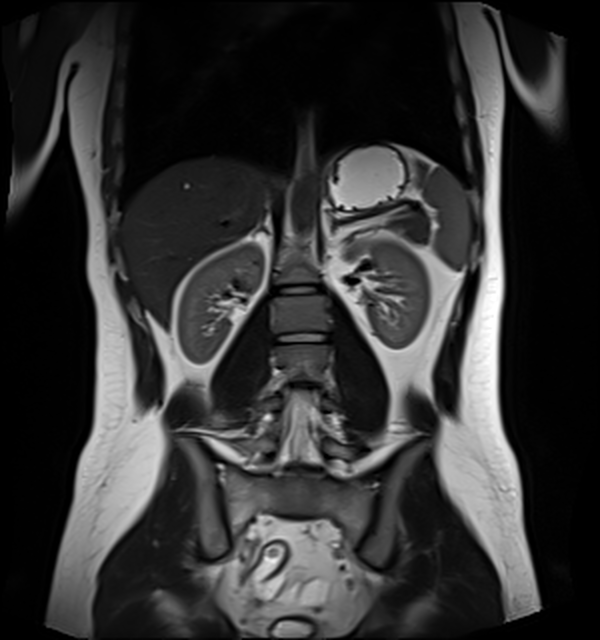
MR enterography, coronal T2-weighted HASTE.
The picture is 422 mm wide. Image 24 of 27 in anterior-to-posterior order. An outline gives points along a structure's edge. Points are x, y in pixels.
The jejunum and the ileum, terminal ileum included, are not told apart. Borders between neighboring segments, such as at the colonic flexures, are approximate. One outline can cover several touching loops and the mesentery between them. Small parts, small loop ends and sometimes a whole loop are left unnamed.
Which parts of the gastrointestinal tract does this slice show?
Seen on this image: the stomach on the left side, the sigmoid colon and the rectum.
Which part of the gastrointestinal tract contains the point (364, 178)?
Stomach.
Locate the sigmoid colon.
Outline 270,540 283,540 289,546 291,553 281,570 281,575 288,584 305,582 310,578 327,582 327,601 319,611 284,603 279,599 262,601 256,595 250,570 256,563 262,546.